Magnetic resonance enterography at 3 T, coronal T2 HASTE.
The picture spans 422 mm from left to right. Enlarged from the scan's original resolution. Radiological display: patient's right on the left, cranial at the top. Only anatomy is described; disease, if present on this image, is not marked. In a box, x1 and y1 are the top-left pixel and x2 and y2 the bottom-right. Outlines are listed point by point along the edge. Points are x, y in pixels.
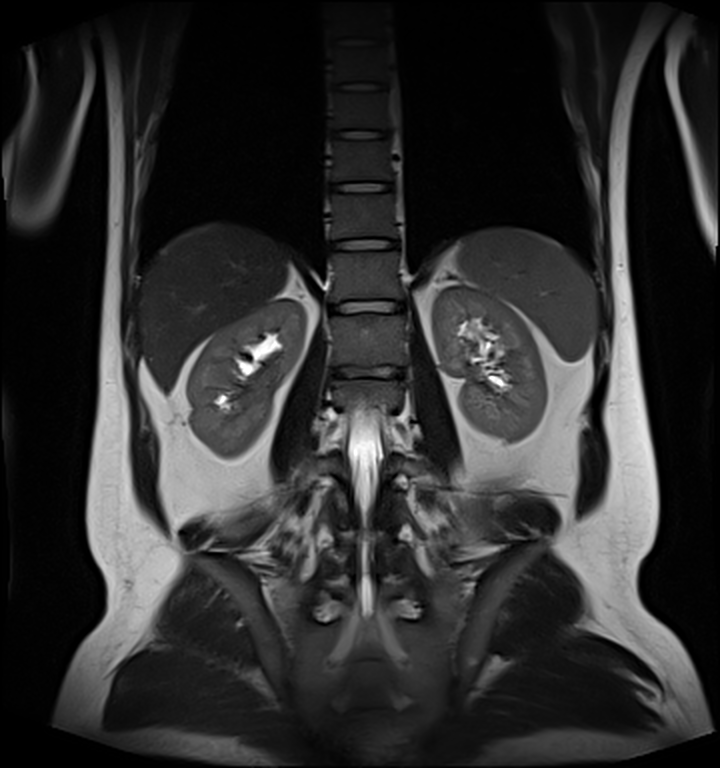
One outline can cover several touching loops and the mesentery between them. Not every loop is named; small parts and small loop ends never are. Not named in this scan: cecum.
This image shows no part of the stomach, small intestine, colon or rectum.